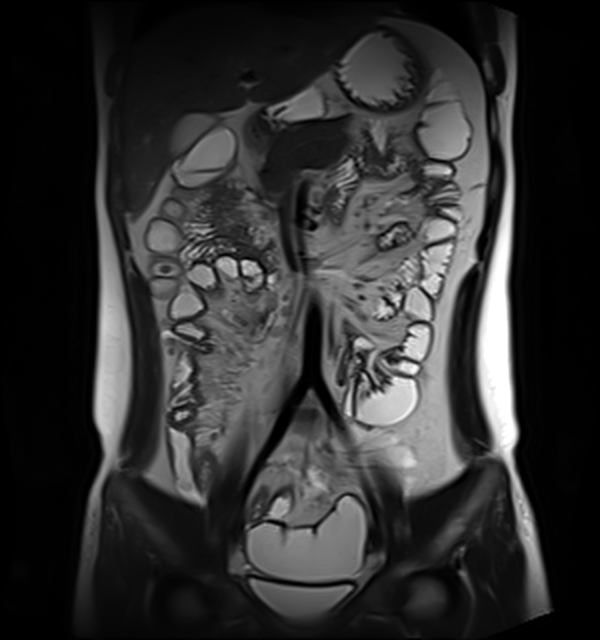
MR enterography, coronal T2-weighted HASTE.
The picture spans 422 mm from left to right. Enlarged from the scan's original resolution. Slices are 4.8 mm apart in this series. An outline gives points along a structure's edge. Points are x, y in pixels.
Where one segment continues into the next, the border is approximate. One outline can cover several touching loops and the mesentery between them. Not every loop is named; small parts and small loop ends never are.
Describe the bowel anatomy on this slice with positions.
Seen on this image: the stomach, the duodenum on both sides, the small intestine (jejunum and ileum) on both sides, the ascending colon on the right side, the transverse colon on the right side, the descending colon on the left side and the sigmoid colon on both sides.
The stomach lies in 2 separate regions: outline (314, 82) (319, 82) (329, 96) (327, 115) (282, 123) (270, 119) (264, 113) (264, 104) (277, 104) (290, 94) (301, 94); outline (378, 26) (397, 28) (427, 56) (427, 87) (411, 107) (389, 117) (376, 117) (352, 105) (336, 91) (330, 77) (330, 66) (344, 48).
Duodenum, 2 separate parts: outline (258, 108) (263, 108) (273, 131) (259, 151) (250, 153) (242, 141) (242, 122); outline (350, 156) (355, 156) (355, 167) (361, 174) (361, 179) (345, 202) (347, 209) (343, 212) (343, 227) (332, 231) (324, 223) (324, 202) (336, 189) (336, 164).
Small intestine (jejunum and ileum), 4 separate parts: outline (214, 180) (231, 180) (239, 188) (237, 215) (253, 230) (258, 246) (273, 242) (273, 249) (266, 251) (263, 257) (277, 270) (279, 277) (271, 287) (264, 285) (259, 291) (246, 291) (246, 284) (239, 279) (224, 281) (209, 294) (209, 311) (195, 320) (196, 324) (209, 328) (213, 351) (195, 358) (199, 364) (195, 383) (203, 394) (205, 409) (183, 429) (193, 434) (193, 471) (196, 471) (196, 462) (204, 452) (211, 452) (219, 468) (219, 477) (209, 490) (209, 507) (198, 509) (174, 493) (172, 487) (172, 466) (166, 441) (166, 422) (172, 421) (168, 417) (172, 358) (164, 341) (164, 336) (170, 333) (164, 314) (176, 291) (174, 252) (188, 237) (184, 235) (184, 228) (192, 223) (200, 200); outline (286, 482) (291, 482) (295, 494) (295, 509) (289, 515) (282, 515) (277, 519) (260, 519) (253, 523) (244, 519) (244, 510) (254, 503) (262, 486) (265, 486) (271, 500) (278, 488); outline (306, 462) (315, 462) (331, 482) (331, 495) (316, 495) (313, 503) (302, 501) (300, 497) (300, 486) (308, 479) (304, 475); outline (378, 118) (385, 120) (390, 136) (411, 132) (419, 149) (430, 160) (455, 164) (463, 190) (463, 219) (457, 230) (451, 271) (435, 308) (433, 347) (417, 372) (421, 401) (411, 421) (391, 429) (368, 427) (342, 415) (342, 400) (346, 397) (348, 378) (356, 363) (356, 348) (350, 341) (354, 334) (361, 332) (375, 338) (376, 354) (386, 346) (401, 344) (406, 335) (406, 314) (403, 311) (391, 321) (376, 321) (372, 312) (384, 295) (382, 290) (390, 285) (398, 264) (408, 256) (415, 256) (422, 249) (422, 242) (412, 239) (405, 245) (394, 245) (382, 251) (376, 247) (376, 236) (398, 220) (417, 230) (428, 213) (419, 193) (402, 193) (412, 185) (407, 175) (380, 179) (364, 177) (358, 171) (356, 156) (352, 154) (359, 154) (366, 145) (364, 124).
Ascending colon: outline (164, 198) (177, 198) (185, 204) (185, 215) (177, 220) (185, 239) (173, 252) (173, 295) (169, 299) (152, 299) (148, 295) (152, 254) (142, 243) (142, 230) (148, 218) (158, 215).
The transverse colon lies at outline (216, 126) (231, 126) (239, 140) (239, 157) (233, 171) (221, 179) (214, 179) (207, 189) (182, 191) (170, 177) (170, 158) (181, 156) (184, 146) (194, 136).
The descending colon appears in 2 parts: outline (348, 340) (353, 350) (353, 361) (342, 387) (338, 385) (336, 377) (336, 362) (346, 349); outline (442, 80) (451, 80) (455, 84) (473, 124) (471, 149) (459, 163) (430, 159) (414, 137) (414, 118) (426, 103) (430, 90).
The sigmoid colon lies in 2 separate regions: outline (342, 490) (353, 490) (365, 500) (369, 518) (371, 545) (367, 550) (365, 569) (359, 575) (321, 587) (284, 585) (267, 575) (260, 575) (244, 559) (240, 551) (240, 536) (250, 524) (260, 520) (285, 520) (294, 526) (311, 526); outline (346, 418) (366, 428) (385, 430) (401, 438) (404, 444) (411, 444) (421, 467) (417, 471) (404, 471) (379, 457) (366, 457) (350, 437).